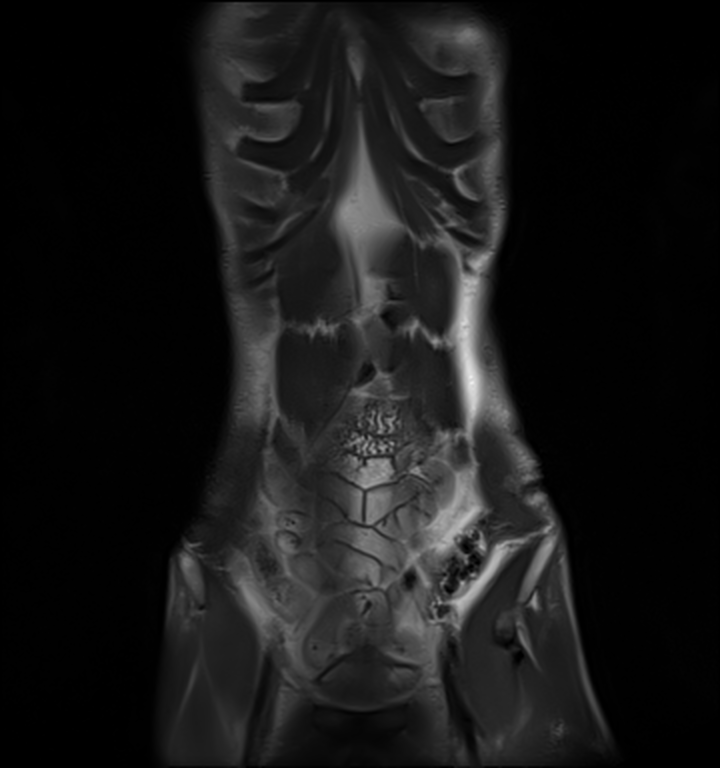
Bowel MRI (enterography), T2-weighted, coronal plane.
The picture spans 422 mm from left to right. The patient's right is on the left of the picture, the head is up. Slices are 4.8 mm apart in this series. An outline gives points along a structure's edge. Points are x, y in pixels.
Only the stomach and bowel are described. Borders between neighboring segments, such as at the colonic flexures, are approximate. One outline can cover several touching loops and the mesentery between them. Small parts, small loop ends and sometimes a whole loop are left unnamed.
The small bowel is seen at outline (394, 382) (403, 382) (412, 396) (429, 400) (435, 406) (447, 433) (465, 440) (469, 459) (463, 467) (453, 470) (455, 491) (449, 507) (425, 528) (421, 543) (407, 550) (389, 593) (377, 594) (391, 618) (389, 631) (380, 633) (361, 619) (344, 619) (333, 659) (325, 667) (312, 667) (304, 655) (304, 640) (328, 606) (348, 597) (350, 584) (338, 577) (333, 587) (320, 591) (298, 581) (309, 598) (309, 611) (297, 621) (288, 621) (268, 601) (254, 573) (250, 546) (254, 542) (267, 544) (283, 573) (298, 581) (288, 558) (274, 543) (282, 511) (274, 499) (274, 488) (286, 469) (288, 456) (292, 450) (303, 450) (308, 434) (343, 410) (350, 398) (377, 398), excluding the area inside outline (316, 526) (327, 526) (331, 530) (329, 543) (323, 552) (327, 565) (312, 553) (310, 547).
The transverse colon occupies outline (390, 308) (403, 316) (397, 333) (403, 336) (407, 346) (409, 359) (405, 365) (393, 373) (378, 373) (371, 381) (352, 385) (337, 397) (324, 401) (318, 395) (318, 374) (336, 344) (349, 336) (353, 338) (357, 351) (363, 354) (370, 338) (390, 335) (380, 321) (380, 314).
Sigmoid colon: outline (474, 532) (481, 538) (479, 547) (489, 549) (483, 571) (469, 584) (467, 591) (438, 605) (435, 619) (429, 623) (404, 611) (398, 596) (395, 593) (390, 595) (390, 590) (402, 581) (406, 568) (419, 568) (425, 582) (428, 570) (420, 563) (420, 558) (426, 552) (445, 554) (454, 547) (456, 538) (471, 536).